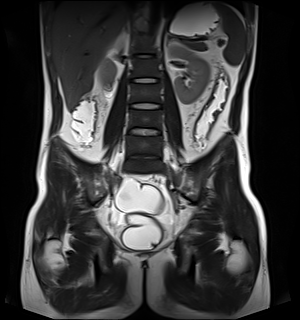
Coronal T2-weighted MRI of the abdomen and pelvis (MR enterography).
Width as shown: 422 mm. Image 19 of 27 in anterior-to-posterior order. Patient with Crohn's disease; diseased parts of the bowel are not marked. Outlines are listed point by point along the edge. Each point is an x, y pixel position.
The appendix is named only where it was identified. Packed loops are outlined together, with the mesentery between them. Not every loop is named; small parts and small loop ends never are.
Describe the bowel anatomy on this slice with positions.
This slice shows the stomach on the patient's left, the small bowel on the patient's right, the ascending colon on the patient's right, the descending colon on the patient's left, the sigmoid colon and the rectum.
The stomach occupies outline 193,1 208,1 215,7 220,17 217,27 209,34 199,36 187,37 170,33 170,23 178,10.
The small bowel is seen at outline 112,205 118,211 124,214 124,221 118,227 114,227 110,223.
The ascending colon lies at outline 87,97 93,97 95,99 98,115 93,140 88,147 80,148 75,143 71,134 71,112 80,100.
The descending colon occupies outline 219,65 223,67 229,76 230,90 222,111 217,115 216,120 211,128 206,147 201,151 198,151 192,144 193,125 202,107 211,94.
The sigmoid colon occupies outline 124,177 134,177 140,183 140,191 127,212 120,211 115,206 113,199 116,192 120,188.
Rectum: outline 141,182 152,184 158,187 161,191 164,198 163,208 160,213 156,215 155,218 163,228 164,233 162,241 153,249 134,251 126,248 122,244 119,236 126,226 125,213 127,213 133,206 137,196 141,191.